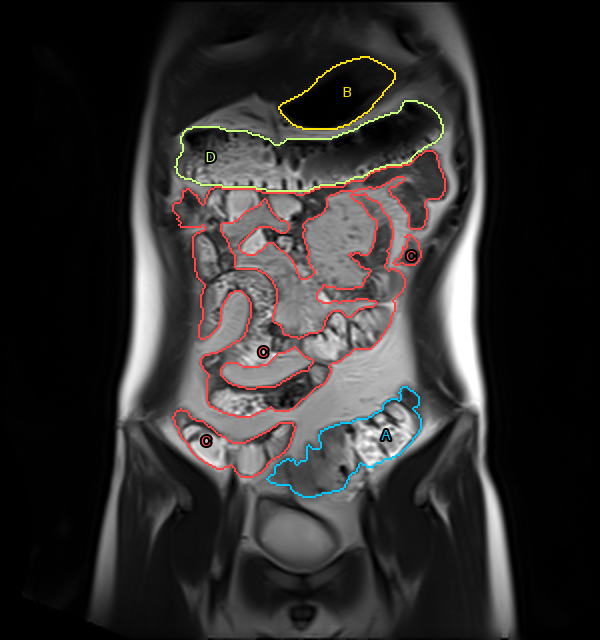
Coronal T2-weighted MRI of the abdomen and pelvis (MR enterography), with lettered outlines.
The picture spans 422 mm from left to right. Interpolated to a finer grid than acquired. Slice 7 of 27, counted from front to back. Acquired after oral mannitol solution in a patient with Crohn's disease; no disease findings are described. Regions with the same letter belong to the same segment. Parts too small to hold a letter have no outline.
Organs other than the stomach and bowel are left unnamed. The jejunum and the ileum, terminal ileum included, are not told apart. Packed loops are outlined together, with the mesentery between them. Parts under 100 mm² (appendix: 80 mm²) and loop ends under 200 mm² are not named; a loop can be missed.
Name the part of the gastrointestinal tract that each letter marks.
A: sigmoid colon
B: stomach
C: small intestine
D: transverse colon